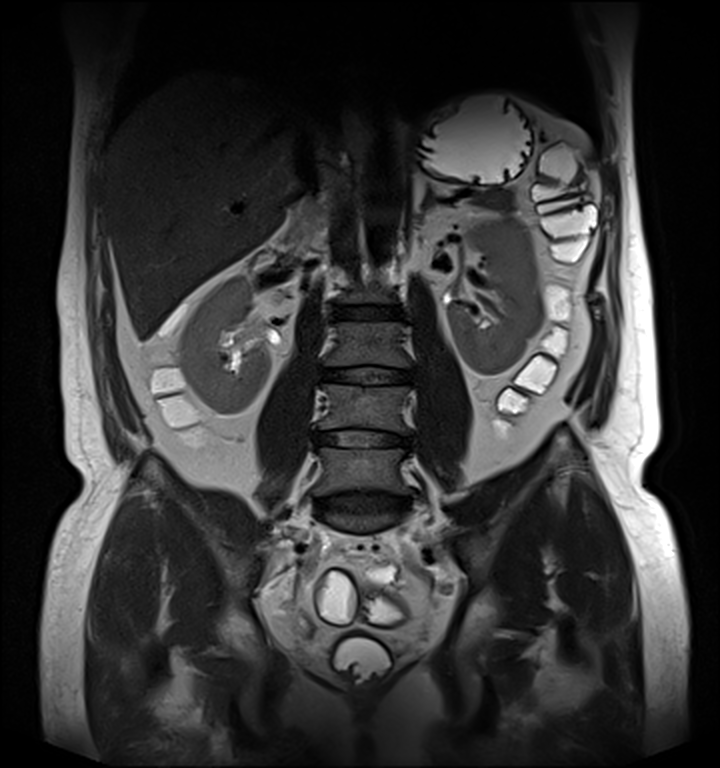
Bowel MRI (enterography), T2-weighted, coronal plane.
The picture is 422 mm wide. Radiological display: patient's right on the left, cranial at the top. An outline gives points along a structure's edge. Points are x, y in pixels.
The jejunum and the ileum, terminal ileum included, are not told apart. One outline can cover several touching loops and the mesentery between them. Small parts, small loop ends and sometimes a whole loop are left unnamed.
This slice shows the stomach on the left side, the ascending colon on the right side, the transverse colon on the left side, the descending colon on the left side, the sigmoid colon and the rectum.
The stomach occupies outline (490, 90) (511, 96) (523, 108) (533, 128) (533, 157) (525, 171) (501, 187) (450, 185) (422, 175) (414, 165) (420, 128) (448, 102).
Ascending colon, 2 separate parts: outline (162, 364) (175, 364) (179, 368) (185, 378) (185, 391) (191, 396) (197, 415) (207, 428) (207, 439) (199, 449) (190, 449) (174, 437) (154, 411) (146, 378) (154, 366); outline (186, 300) (185, 313) (173, 335) (157, 341) (150, 341) (152, 332) (164, 321) (164, 318).
The transverse colon occupies outline (560, 138) (575, 146) (583, 169) (561, 187) (540, 187) (534, 183) (538, 156) (544, 146).
The descending colon is seen at outline (580, 170) (589, 174) (591, 197) (599, 210) (597, 237) (581, 260) (579, 281) (573, 292) (569, 345) (559, 360) (559, 377) (545, 393) (531, 398) (527, 411) (513, 422) (509, 435) (496, 437) (492, 431) (494, 398) (534, 351) (546, 327) (542, 296) (550, 281) (552, 258) (528, 192) (532, 186) (561, 188).
The sigmoid colon lies in 2 separate regions: outline (330, 564) (341, 564) (355, 572) (361, 584) (363, 597) (355, 627) (340, 629) (324, 623) (312, 607) (314, 580); outline (386, 558) (393, 558) (401, 564) (399, 575) (407, 583) (399, 589) (368, 587) (362, 579) (362, 570) (372, 562).
Rectum, 2 separate parts: outline (350, 628) (367, 630) (389, 646) (395, 660) (391, 673) (371, 685) (356, 687) (330, 669) (330, 648); outline (368, 588) (389, 590) (399, 596) (409, 608) (407, 623) (393, 629) (362, 625) (360, 608) (364, 590).